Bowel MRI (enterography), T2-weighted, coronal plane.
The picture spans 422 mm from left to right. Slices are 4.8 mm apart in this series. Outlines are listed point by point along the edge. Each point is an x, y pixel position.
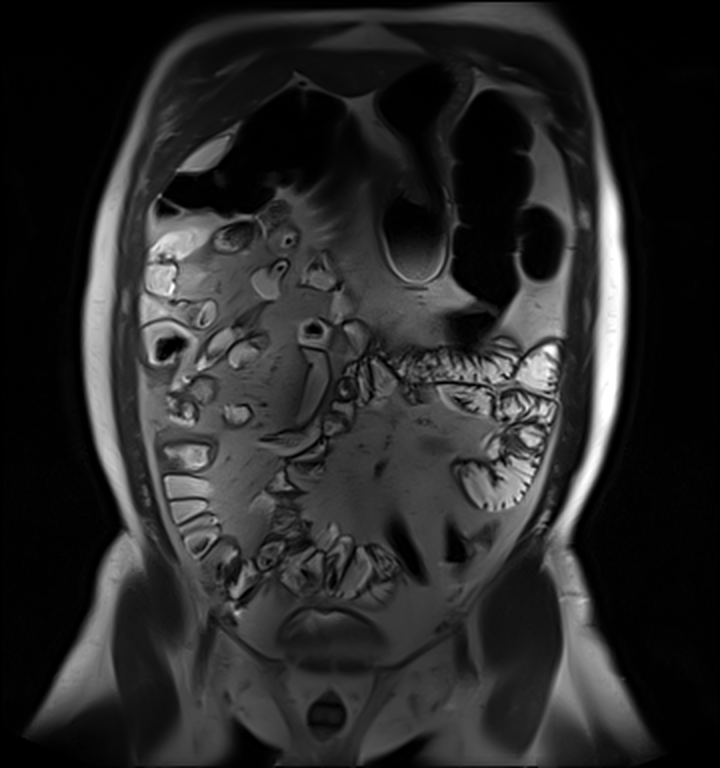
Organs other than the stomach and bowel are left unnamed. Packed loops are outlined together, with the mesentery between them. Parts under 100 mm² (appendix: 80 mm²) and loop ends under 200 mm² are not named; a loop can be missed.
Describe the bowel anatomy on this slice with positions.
This slice shows the stomach, the small intestine on both sides of the midline, the ascending colon on the patient's right, the transverse colon on both sides of the midline, the descending colon on the patient's left and the sigmoid colon.
Stomach: outline 432,58 455,58 469,66 473,93 447,136 449,229 445,267 431,281 406,283 388,269 382,255 374,215 376,204 366,177 366,156 375,150 402,172 412,173 404,144 376,115 374,98 396,76.
Small intestine, 2 separate parts: outline 268,202 287,204 289,219 301,232 299,247 291,254 293,263 301,266 312,256 321,256 343,278 343,291 355,302 355,313 398,346 449,346 460,352 479,352 496,336 505,334 513,336 527,350 542,338 559,338 563,348 561,403 541,467 525,497 515,507 499,513 472,507 448,469 454,458 482,455 482,438 500,429 493,419 446,407 435,397 412,405 399,393 364,407 351,429 331,444 323,477 299,503 301,515 316,526 335,522 358,544 373,542 395,556 401,575 393,599 377,611 366,611 355,605 312,607 303,601 284,601 273,591 264,591 247,604 239,623 232,625 226,619 228,604 224,596 212,587 202,566 184,549 178,530 168,517 156,457 158,436 168,422 162,390 152,387 142,361 136,302 150,250 166,232 184,226 215,230 238,220 253,220, not counting the area inside outline 256,246 263,246 275,257 249,272 247,283 255,296 251,305 226,313 213,297 198,295 200,284 206,277 206,258 231,256 and outline 304,288 327,299 295,326 295,345 307,368 307,383 291,420 293,429 282,431 277,441 255,442 258,448 279,456 279,467 251,500 251,505 267,516 267,531 253,553 244,555 238,540 224,533 222,522 210,505 214,486 204,472 218,457 218,442 211,433 198,429 202,408 211,404 218,393 218,382 212,373 216,366 223,364 234,372 258,376 265,376 274,367 270,334 260,325 262,312 290,292; outline 228,402 249,404 255,414 253,423 239,429 224,425 220,408.
The ascending colon lies at outline 174,180 192,200 225,208 231,217 220,217 197,205 193,211 179,217 158,215 156,202.
The transverse colon lies in 2 separate regions: outline 286,90 315,90 339,98 357,116 365,138 365,165 355,180 349,202 353,245 341,259 328,251 328,224 322,223 318,212 308,205 307,195 278,189 261,209 232,217 225,207 192,199 174,179 180,174 203,174 217,168 238,143 248,118 264,102; outline 486,88 519,98 533,126 533,145 529,150 533,183 525,200 521,240 521,259 531,279 519,270 521,287 503,314 499,329 479,349 466,351 448,345 436,329 436,320 444,310 472,301 472,296 460,289 450,275 450,244 458,218 450,193 452,158 448,136 468,102.
The descending colon occupies outline 534,204 549,208 557,216 565,236 557,273 547,281 534,281 522,259 524,214.
Sigmoid colon, 2 separate parts: outline 394,514 405,520 423,556 431,578 427,585 414,585 404,575 382,535 384,522; outline 448,520 455,522 466,536 471,536 488,522 499,524 491,549 478,551 471,565 463,571 454,571 442,559 444,524.